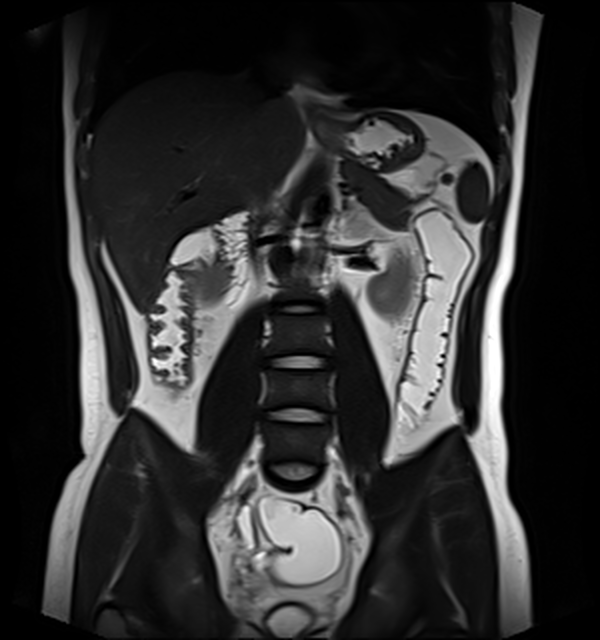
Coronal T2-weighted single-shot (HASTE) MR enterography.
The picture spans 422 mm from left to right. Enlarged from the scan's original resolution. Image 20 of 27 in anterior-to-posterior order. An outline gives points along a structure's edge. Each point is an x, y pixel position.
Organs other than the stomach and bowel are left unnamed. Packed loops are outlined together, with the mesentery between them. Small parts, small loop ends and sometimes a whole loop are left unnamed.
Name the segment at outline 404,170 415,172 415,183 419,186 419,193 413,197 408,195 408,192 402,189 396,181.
Transverse colon.
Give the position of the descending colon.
Outline 424,200 435,200 449,212 473,248 473,263 465,274 453,308 443,383 427,415 417,422 415,429 406,429 396,419 394,402 396,382 406,359 408,334 422,299 426,275 424,256 412,227 414,212.
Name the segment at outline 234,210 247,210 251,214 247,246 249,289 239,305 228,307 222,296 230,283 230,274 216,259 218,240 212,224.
Duodenum.
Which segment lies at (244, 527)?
Small intestine.
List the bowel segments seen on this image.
This slice shows the stomach on the patient's left, the duodenum on the patient's right, the small intestine on the patient's right, the ascending colon on the patient's right, the transverse colon on the patient's left, the descending colon on the patient's left, the sigmoid colon and the rectum.